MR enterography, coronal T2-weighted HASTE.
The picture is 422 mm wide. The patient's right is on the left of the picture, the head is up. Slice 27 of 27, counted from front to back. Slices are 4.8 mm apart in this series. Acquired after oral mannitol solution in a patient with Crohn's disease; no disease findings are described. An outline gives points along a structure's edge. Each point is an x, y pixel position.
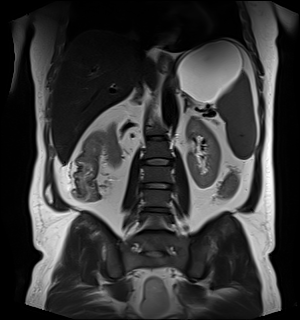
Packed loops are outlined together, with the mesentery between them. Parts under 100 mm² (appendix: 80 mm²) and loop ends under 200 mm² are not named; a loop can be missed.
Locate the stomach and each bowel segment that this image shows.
Stomach: outline 222,39 230,40 238,46 243,58 243,71 230,88 214,103 208,104 197,102 179,89 178,80 175,75 176,66 181,58 188,52 195,50 210,41.
The small intestine lies at outline 68,161 71,162 69,175 71,178 70,190 67,189 61,173 61,168.
The cecum occupies outline 72,188 97,189 98,192 101,195 101,199 92,202 80,202 76,200 76,198 73,198 71,196.
The ascending colon occupies outline 96,130 101,132 103,140 102,147 98,155 98,172 96,176 98,189 90,187 75,187 73,177 73,173 77,169 75,159 82,153 81,148 88,135.
The descending colon is seen at outline 230,171 234,171 239,175 239,188 229,199 223,200 218,196 217,191 225,175.
The rectum is seen at outline 151,276 161,279 165,290 169,295 169,303 163,313 146,318 140,313 139,307 143,299 144,282.